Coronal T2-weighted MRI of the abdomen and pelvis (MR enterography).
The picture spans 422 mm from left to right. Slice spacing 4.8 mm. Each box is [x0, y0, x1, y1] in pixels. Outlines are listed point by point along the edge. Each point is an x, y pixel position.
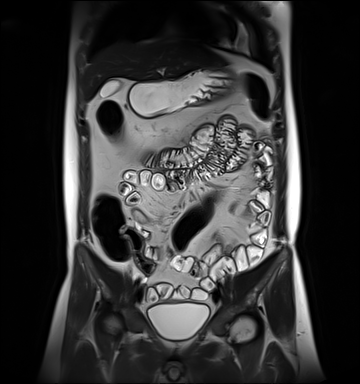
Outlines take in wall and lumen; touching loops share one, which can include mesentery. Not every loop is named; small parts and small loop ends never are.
Seen on this image: the stomach on both sides, the small intestine on both sides, the cecum on the right side, the ascending colon on the right side, the transverse colon on both sides, the descending colon on the left side and the sigmoid colon.
Bowel segments:
- Stomach: box [127, 67, 237, 119]
- Small intestine: outline 223,114 232,115 239,124 251,126 258,134 266,134 274,151 274,186 271,191 271,218 267,227 268,236 263,254 257,262 252,263 245,270 227,276 223,282 217,282 215,287 208,293 207,298 204,300 176,300 168,298 154,303 148,302 145,300 146,289 157,282 168,282 174,287 182,284 190,289 199,286 197,278 188,273 177,271 170,266 169,250 174,254 191,255 199,258 217,241 213,237 215,234 218,236 223,246 227,246 230,249 239,244 248,245 251,242 249,224 253,222 255,218 245,215 244,210 247,202 254,197 252,191 258,186 258,181 252,168 251,159 249,159 236,171 226,172 208,181 190,185 184,190 170,192 166,189 155,190 150,185 136,186 136,190 141,196 141,200 137,206 147,217 146,222 142,226 151,233 150,238 146,242 149,245 162,248 162,258 156,263 155,270 148,277 145,283 132,280 130,271 134,264 133,254 128,240 120,232 123,225 127,227 134,225 131,208 125,203 124,197 118,191 118,185 122,180 122,173 128,169 136,171 144,169 140,161 140,157 147,150 157,153 164,148 181,148 187,145 193,131 199,125 206,122 214,124
- Cecum: outline 116,226 120,227 119,232 123,236 130,249 131,256 128,261 112,260 106,256 101,249 101,238 109,229
- Ascending colon: outline 101,193 107,193 118,198 125,222 110,227 99,239 92,226 91,214 95,199
- Transverse colon: box [95, 99, 124, 143]; outline 247,72 254,72 260,75 265,80 268,89 252,94 249,98 243,84 243,76
- Descending colon: box [249, 90, 273, 121]
- Sigmoid colon: outline 210,193 215,193 217,199 213,204 213,211 207,224 190,240 183,251 177,251 171,239 175,224 187,211 196,206 201,206 205,202 204,198